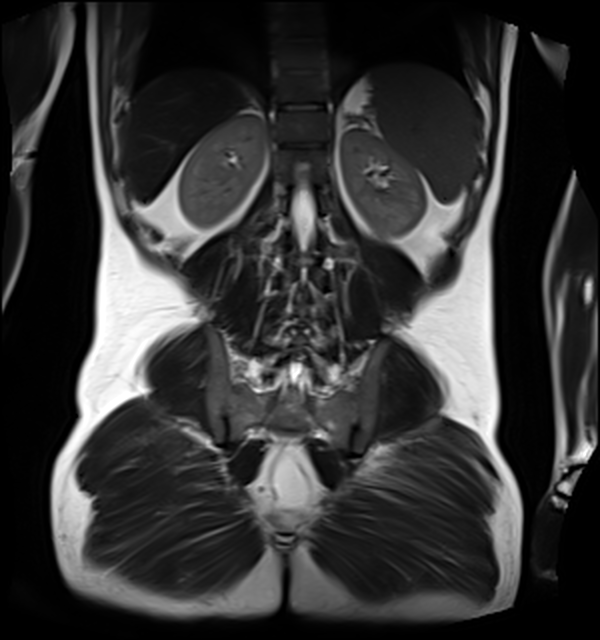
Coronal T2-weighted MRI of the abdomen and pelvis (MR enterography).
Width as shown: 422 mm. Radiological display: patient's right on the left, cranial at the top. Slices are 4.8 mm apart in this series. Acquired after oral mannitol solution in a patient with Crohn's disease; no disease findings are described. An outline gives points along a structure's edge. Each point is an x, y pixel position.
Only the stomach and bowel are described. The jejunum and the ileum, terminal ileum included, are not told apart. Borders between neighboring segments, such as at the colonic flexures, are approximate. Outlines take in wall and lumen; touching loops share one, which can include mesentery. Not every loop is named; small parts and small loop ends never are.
This slice shows the stomach on the patient's left and the rectum.
The stomach lies at outline (364, 78) (371, 82) (369, 89) (373, 92) (369, 109) (359, 117) (342, 115) (338, 111) (342, 96) (352, 84).
The rectum occupies outline (280, 450) (291, 450) (311, 474) (311, 497) (299, 511) (278, 511) (272, 505) (274, 486) (270, 470).